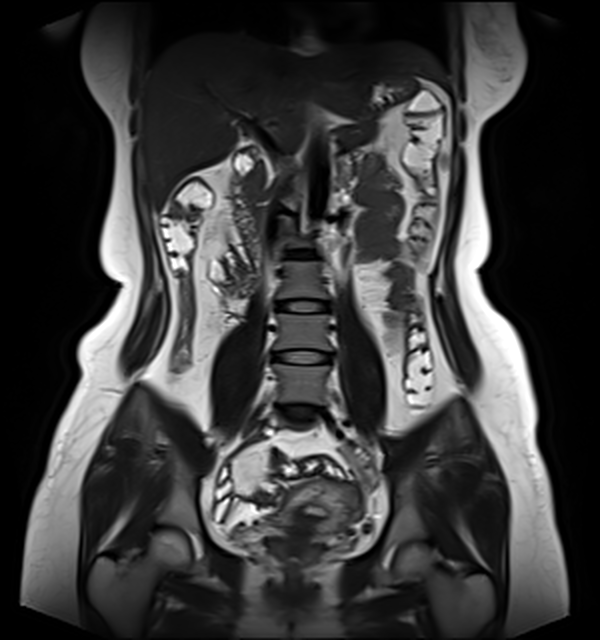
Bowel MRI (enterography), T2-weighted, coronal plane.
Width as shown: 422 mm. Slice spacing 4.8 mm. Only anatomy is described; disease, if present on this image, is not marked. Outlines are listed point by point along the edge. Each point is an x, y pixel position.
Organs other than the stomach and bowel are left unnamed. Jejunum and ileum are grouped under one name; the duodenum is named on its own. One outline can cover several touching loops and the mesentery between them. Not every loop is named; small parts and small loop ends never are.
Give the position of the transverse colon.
Outline (194, 176) (203, 178) (213, 190) (213, 207) (200, 211) (195, 219) (178, 219) (168, 215) (166, 210) (172, 207) (176, 190); outline (422, 90) (427, 90) (433, 96) (437, 102) (437, 107) (433, 109) (410, 109) (408, 107) (414, 96) (417, 96).
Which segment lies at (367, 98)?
Stomach.
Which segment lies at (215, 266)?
Small intestine (jejunum and ileum).
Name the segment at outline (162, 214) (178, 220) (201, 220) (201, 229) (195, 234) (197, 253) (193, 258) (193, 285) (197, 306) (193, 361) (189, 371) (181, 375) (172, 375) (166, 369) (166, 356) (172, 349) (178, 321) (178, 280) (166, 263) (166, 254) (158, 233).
Ascending colon.
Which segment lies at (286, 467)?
Sigmoid colon.
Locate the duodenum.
Outline (242, 146) (257, 148) (255, 169) (241, 183) (263, 238) (265, 259) (261, 275) (254, 273) (230, 221) (228, 186) (234, 175) (230, 167) (230, 154).
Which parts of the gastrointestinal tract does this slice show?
Seen on this image: the stomach, the duodenum to the right of the midline, the small intestine (jejunum and ileum) on both sides of the midline, the ascending colon to the right of the midline, the transverse colon on both sides of the midline, the descending colon to the left of the midline and the sigmoid colon.